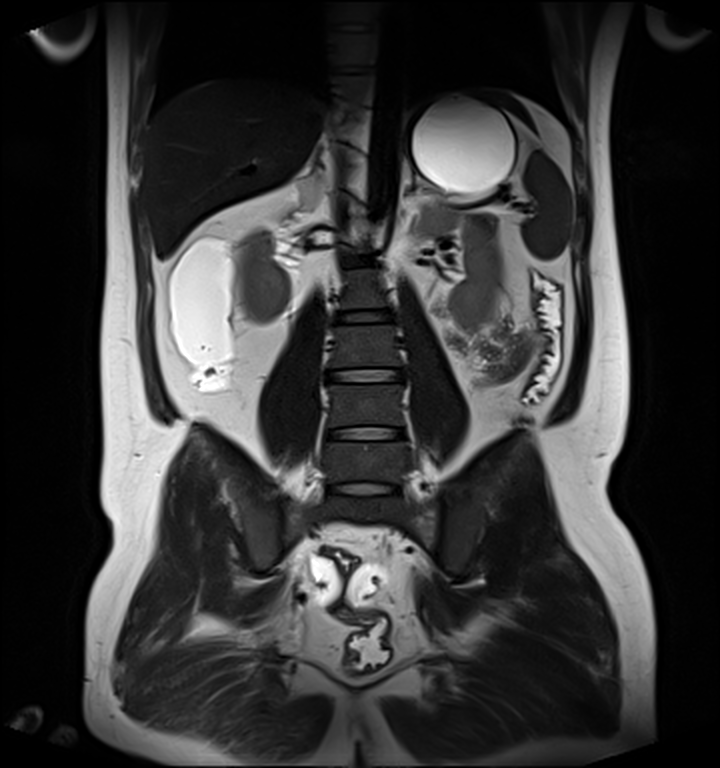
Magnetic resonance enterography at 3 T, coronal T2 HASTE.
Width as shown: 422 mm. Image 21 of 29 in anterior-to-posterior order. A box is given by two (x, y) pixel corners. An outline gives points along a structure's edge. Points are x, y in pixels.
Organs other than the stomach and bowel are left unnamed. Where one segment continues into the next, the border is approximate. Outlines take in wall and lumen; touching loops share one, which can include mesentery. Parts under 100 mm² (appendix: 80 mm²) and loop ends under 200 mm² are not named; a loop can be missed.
Seen on this image: the stomach to the left of the midline, the duodenum to the right of the midline, the jejunum/ileum on both sides of the midline, the ascending colon to the right of the midline, the descending colon to the left of the midline, the sigmoid colon and the rectum.
Bowel segments:
- Stomach: box (408, 92)-(517, 197)
- Duodenum: box (274, 212)-(303, 269)
- Jejunum/ileum: box (298, 552)-(389, 609); box (446, 316)-(539, 387)
- Ascending colon: box (168, 234)-(235, 393)
- Descending colon: outline (530, 268) (539, 268) (563, 284) (563, 365) (547, 397) (537, 405) (522, 405) (518, 394) (544, 349) (530, 309)
- Sigmoid colon: outline (322, 546) (347, 550) (350, 554) (353, 554) (351, 557) (357, 560) (357, 565) (353, 569) (338, 567) (336, 560) (331, 555) (318, 551)
- Rectum: box (326, 602)-(393, 677)